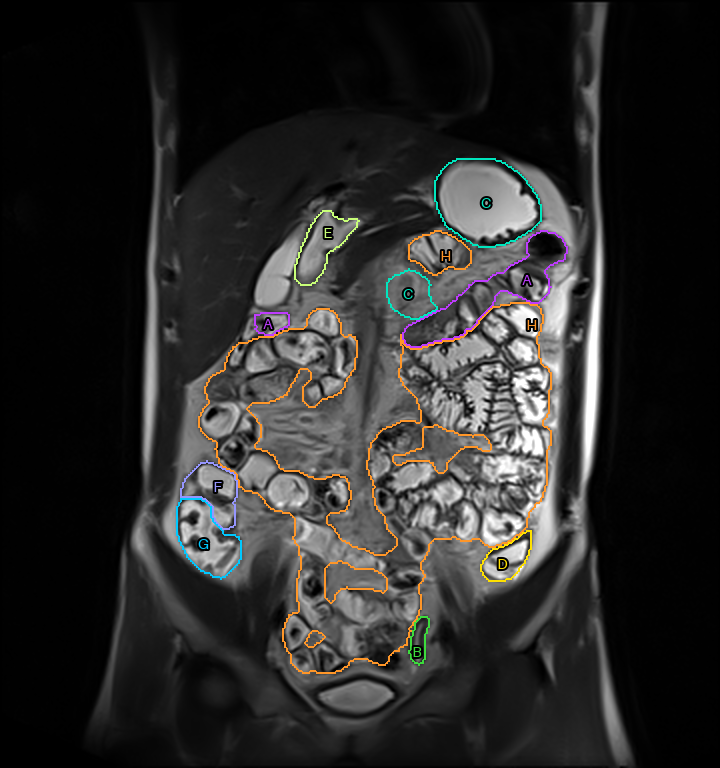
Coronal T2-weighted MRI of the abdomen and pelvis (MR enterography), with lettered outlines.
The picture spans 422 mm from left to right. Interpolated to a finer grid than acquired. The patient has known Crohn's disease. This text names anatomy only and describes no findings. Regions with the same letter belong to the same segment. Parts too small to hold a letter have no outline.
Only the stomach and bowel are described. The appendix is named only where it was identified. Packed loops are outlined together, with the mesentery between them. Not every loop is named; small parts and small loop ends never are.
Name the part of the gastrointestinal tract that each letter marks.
A: transverse colon
B: sigmoid colon
C: stomach
D: descending colon
E: duodenum
F: ascending colon
G: cecum
H: small bowel